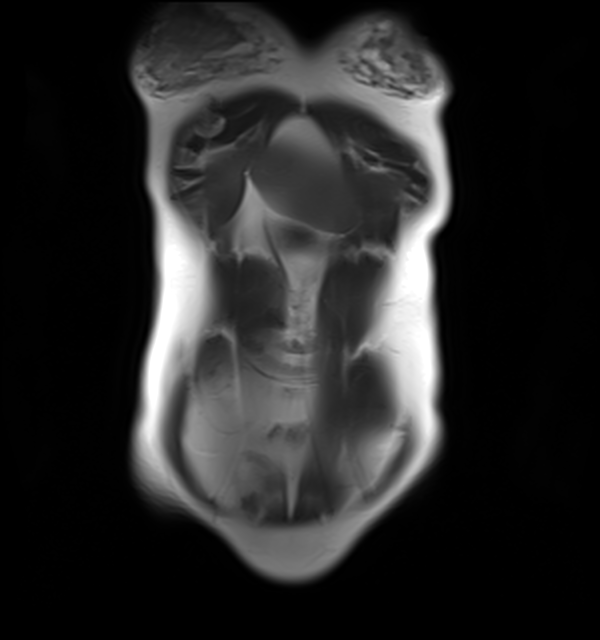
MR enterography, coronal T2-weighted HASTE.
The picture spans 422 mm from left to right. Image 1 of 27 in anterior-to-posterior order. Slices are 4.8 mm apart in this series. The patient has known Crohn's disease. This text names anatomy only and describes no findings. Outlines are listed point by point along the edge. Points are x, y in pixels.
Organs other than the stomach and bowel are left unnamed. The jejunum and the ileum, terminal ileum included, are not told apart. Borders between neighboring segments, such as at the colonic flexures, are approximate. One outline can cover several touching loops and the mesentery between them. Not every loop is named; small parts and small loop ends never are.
Seen on this image: the stomach.
Stomach: outline 286,230 301,230 309,234 311,243 303,249 286,247 282,239.